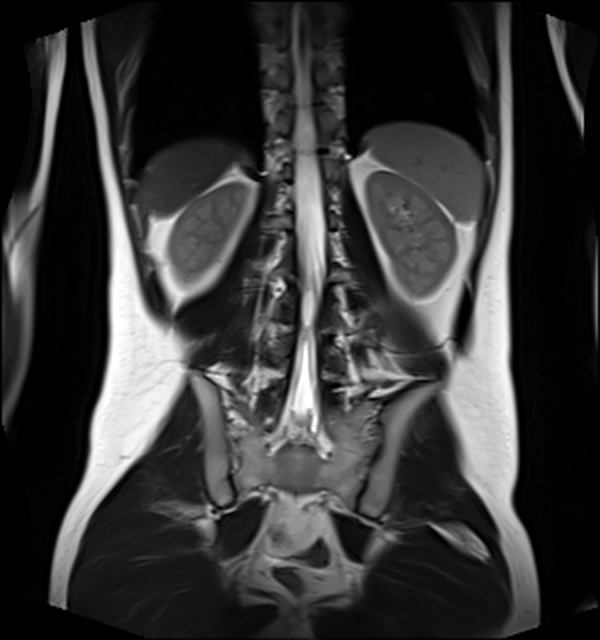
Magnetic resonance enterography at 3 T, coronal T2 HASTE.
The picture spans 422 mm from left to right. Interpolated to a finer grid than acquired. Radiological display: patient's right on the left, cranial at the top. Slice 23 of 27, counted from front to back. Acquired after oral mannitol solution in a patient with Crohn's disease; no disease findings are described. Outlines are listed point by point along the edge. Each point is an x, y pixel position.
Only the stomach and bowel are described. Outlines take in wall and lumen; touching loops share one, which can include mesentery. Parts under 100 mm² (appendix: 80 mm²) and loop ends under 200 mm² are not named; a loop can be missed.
Seen on this image: the rectum.
Rectum: outline 314,538 327,540 329,565 327,569 314,569 305,563 295,566 295,571 305,578 307,584 307,597 302,601 292,597 270,575 270,570 272,566 293,566 293,563 284,558 291,558 307,550.